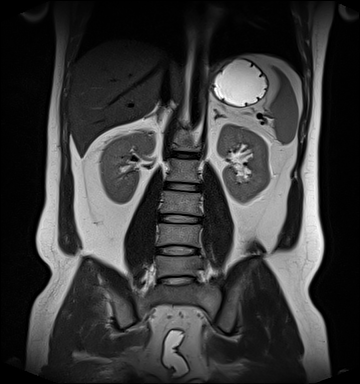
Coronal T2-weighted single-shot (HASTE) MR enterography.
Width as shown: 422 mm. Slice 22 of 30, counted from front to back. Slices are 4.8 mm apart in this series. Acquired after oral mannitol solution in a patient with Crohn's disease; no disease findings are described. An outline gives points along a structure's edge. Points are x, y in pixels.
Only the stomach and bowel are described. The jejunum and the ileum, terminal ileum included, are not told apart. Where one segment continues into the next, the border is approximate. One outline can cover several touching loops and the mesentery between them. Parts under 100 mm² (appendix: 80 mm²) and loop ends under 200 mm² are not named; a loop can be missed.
This slice shows the stomach on the patient's left, the sigmoid colon and the rectum.
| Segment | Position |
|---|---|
| stomach | outline 236,57 252,61 265,74 269,83 265,95 256,103 245,107 234,107 221,102 213,95 211,90 215,74 224,64 |
| sigmoid colon | outline 174,328 182,329 184,331 184,338 181,342 174,341 165,336 170,329 |
| rectum | outline 165,337 180,343 178,350 185,358 190,369 189,372 182,377 172,377 170,372 161,363 162,342 |